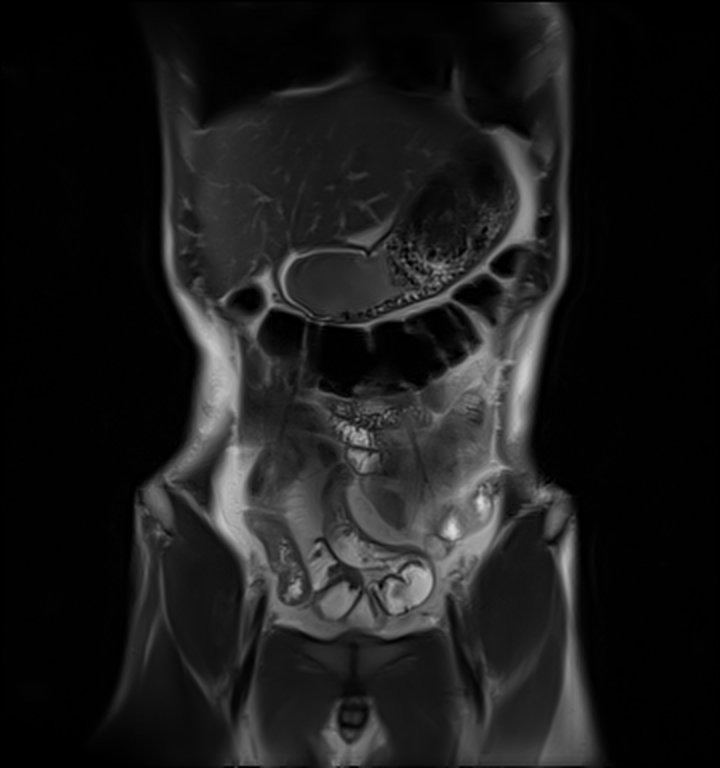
Coronal T2-weighted MRI of the abdomen and pelvis (MR enterography).
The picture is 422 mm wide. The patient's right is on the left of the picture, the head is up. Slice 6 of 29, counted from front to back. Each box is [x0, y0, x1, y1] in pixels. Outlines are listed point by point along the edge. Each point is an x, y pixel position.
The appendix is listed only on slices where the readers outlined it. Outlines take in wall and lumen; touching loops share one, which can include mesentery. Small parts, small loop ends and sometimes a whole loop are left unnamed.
The slice passes through the stomach on both sides of the midline, the jejunum/ileum on both sides of the midline and the transverse colon on both sides of the midline.
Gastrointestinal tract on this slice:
- Stomach: outline 478,138 487,138 497,146 515,180 519,199 503,239 463,277 435,297 361,323 316,321 282,301 272,274 278,258 288,248 322,242 369,248 394,223 420,176 456,148
- Jejunum/ileum: outline 338,468 347,468 353,476 347,486 347,505 353,521 378,542 423,552 435,572 435,587 429,599 403,615 390,617 375,633 358,631 343,621 326,621 309,601 293,607 282,603 276,591 278,578 268,565 266,550 244,521 244,514 283,518 299,549 305,552 324,533 324,486; outline 288,438 311,438 335,446 341,459 332,461 325,455 314,455 302,461 287,486 283,500 285,513 274,511 259,501 252,505 246,497 246,470 250,462 270,446; outline 332,400 353,402 366,410 377,408 382,402 407,406 399,425 383,432 381,459 371,473 358,475 344,457 344,444 324,427 324,406; outline 372,488 395,494 403,506 405,529 382,517; box [436, 510, 465, 543]; box [470, 482, 493, 523]
- Transverse colon: outline 510,244 523,246 525,255 515,275 501,280 509,300 505,313 495,325 486,325 476,317 481,345 467,359 419,389 391,395 342,397 317,387 294,387 282,377 256,339 262,316 242,317 230,307 230,296 238,288 257,284 265,294 266,310 281,308 316,322 367,328 447,302 460,284 487,272 490,260